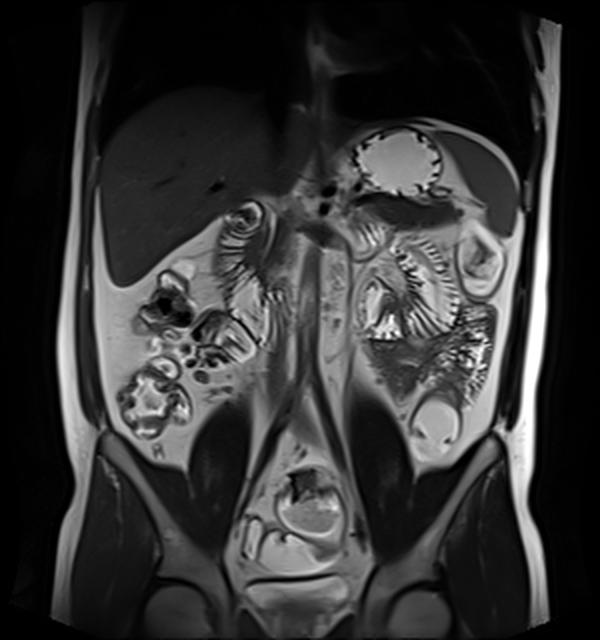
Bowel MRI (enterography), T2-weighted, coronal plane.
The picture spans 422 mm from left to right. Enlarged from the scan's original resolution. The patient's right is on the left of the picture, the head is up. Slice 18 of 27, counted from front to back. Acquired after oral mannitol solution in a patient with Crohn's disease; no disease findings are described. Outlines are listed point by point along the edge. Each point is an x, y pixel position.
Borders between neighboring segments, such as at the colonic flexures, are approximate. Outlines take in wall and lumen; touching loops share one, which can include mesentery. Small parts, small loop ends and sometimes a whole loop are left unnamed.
The slice passes through the stomach on the patient's left, the duodenum on both sides of the midline, the jejunum/ileum on both sides of the midline, the cecum on the patient's right, the ascending colon on the patient's right, the descending colon on the patient's left and the sigmoid colon.
The stomach lies at outline 392,126 413,126 425,132 441,152 443,171 431,191 421,197 402,199 378,193 360,179 350,161 354,144.
The duodenum appears in 2 parts: outline 250,198 267,204 267,221 249,240 245,250 247,259 270,284 283,280 297,290 293,313 275,330 271,345 263,349 258,349 252,336 234,321 229,311 222,313 224,302 220,282 212,273 212,256 224,214; outline 370,222 385,228 387,241 385,245 375,249 362,249 356,241 356,232 362,224.
The jejunum/ileum appears in 3 parts: outline 208,308 222,314 229,312 233,321 251,336 257,353 245,363 206,369 209,379 205,383 196,381 191,369 184,369 177,381 189,394 193,411 187,423 178,425 168,413 166,384 146,365 150,357 148,340 152,334 161,334 170,328 179,330 191,326 196,314; outline 250,516 259,516 270,528 319,540 331,554 333,563 311,575 274,575 266,571 257,561 250,561 240,553 244,526; outline 394,232 433,242 447,262 447,273 459,295 464,300 485,302 495,308 493,351 487,377 469,403 464,399 464,372 457,367 446,371 435,385 418,387 403,401 394,401 370,363 366,334 358,321 358,302 362,288 372,278 383,280 398,294 406,289 404,274 386,245.
Cecum: outline 156,400 165,404 169,414 163,431 153,439 136,437 122,421 120,412 129,412 140,404.
The ascending colon appears in 2 parts: outline 142,366 147,366 165,384 167,409 161,399 156,399 140,403 129,411 120,411 116,392 128,381 130,374; outline 164,268 191,278 189,297 195,310 193,323 179,329 170,327 161,333 140,335 132,329 132,318 138,306 150,297 156,276.
The descending colon lies in 2 separate regions: outline 456,368 463,372 461,421 441,411 416,409 420,396 435,386 446,372; outline 470,222 479,222 487,228 505,250 501,283 485,301 472,301 466,297 454,261 454,244.
The sigmoid colon appears in 2 parts: outline 306,466 323,468 333,478 333,485 345,508 339,533 304,537 288,531 274,513 274,496 284,487 286,474; outline 414,408 441,412 461,422 461,433 445,455 425,463 412,457 408,449 408,420.